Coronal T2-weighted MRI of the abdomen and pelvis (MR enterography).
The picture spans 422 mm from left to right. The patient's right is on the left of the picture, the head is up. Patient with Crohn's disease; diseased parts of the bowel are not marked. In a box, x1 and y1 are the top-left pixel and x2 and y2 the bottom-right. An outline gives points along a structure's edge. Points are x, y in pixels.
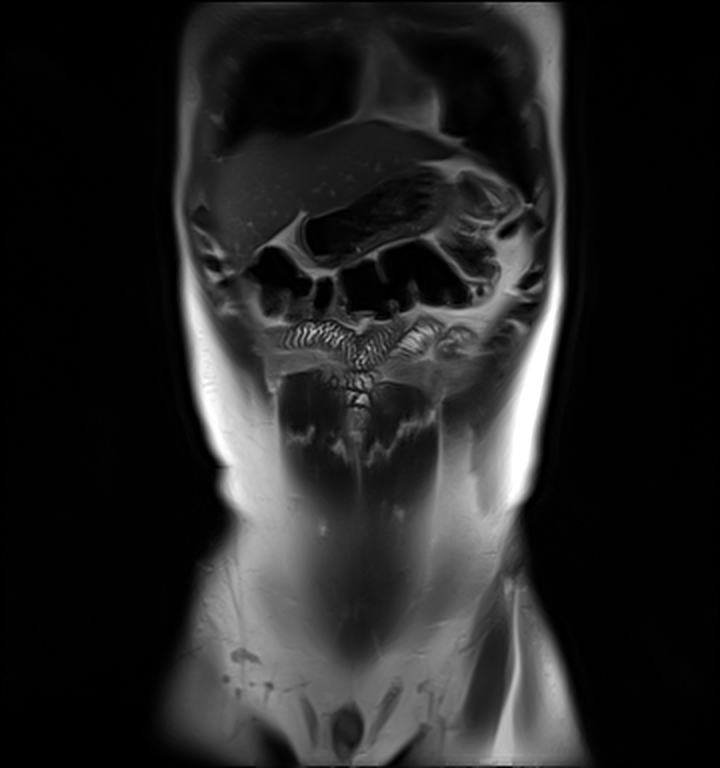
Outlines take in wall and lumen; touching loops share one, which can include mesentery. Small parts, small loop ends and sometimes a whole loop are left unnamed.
This slice shows the stomach on both sides of the midline, the jejunum/ileum on both sides of the midline and the transverse colon on both sides of the midline.
The stomach is seen at outline 422,166 441,168 461,192 457,209 441,229 390,243 341,269 318,267 300,247 296,228 308,214 349,198 384,178.
The jejunum/ileum occupies outline 420,316 433,316 448,328 465,326 475,336 461,356 471,362 469,377 450,389 443,399 436,399 431,391 418,391 413,381 380,379 371,392 371,405 354,409 328,381 332,372 344,369 339,359 315,347 286,349 268,337 274,328 289,328 316,318 333,318 361,332 382,320 411,326, excluding the area inside outline 432,346 435,350 435,355 439,358 437,363 435,361 426,361 425,359 416,359 420,354 425,354.
The transverse colon is seen at outline 460,172 481,172 496,186 509,186 521,204 517,231 493,238 501,275 487,301 467,309 418,303 391,319 364,317 357,321 337,317 282,321 279,315 268,317 262,313 258,288 246,279 244,270 264,246 283,248 306,274 319,278 335,276 346,266 375,258 382,248 396,242 421,238 433,244 434,236 446,222 454,221 460,207 462,192 456,185.